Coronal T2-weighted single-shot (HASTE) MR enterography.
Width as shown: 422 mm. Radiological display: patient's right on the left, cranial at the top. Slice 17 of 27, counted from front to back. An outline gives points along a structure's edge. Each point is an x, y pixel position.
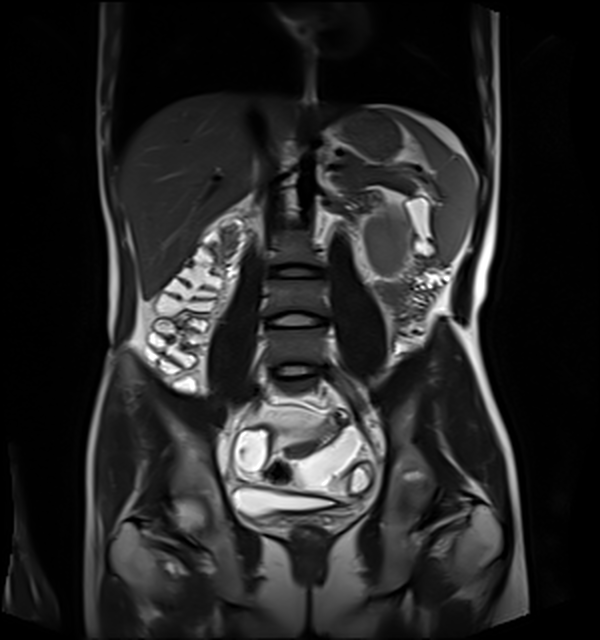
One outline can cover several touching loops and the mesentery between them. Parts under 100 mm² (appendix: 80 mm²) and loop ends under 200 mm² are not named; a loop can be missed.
Seen on this image: the stomach on the left side, the duodenum on the right side, the small intestine on both sides, the cecum on the right side, the ascending colon on the right side, the descending colon on the left side, the sigmoid colon and the rectum.
The stomach is seen at outline 360,110 381,110 397,122 403,136 403,147 395,159 370,161 349,143 340,141 338,134 344,120.
Duodenum: outline 240,202 243,202 245,221 251,230 249,243 239,260 237,275 233,279 224,279 220,264 228,240 221,233 216,235 216,226 220,216.
Small intestine, 5 separate parts: outline 188,318 203,318 209,324 207,333 197,343 188,341 180,333 182,322; outline 252,424 265,424 275,435 269,442 271,455 265,465 255,473 244,473 232,461 232,440 242,428; outline 322,388 327,388 332,404 343,406 349,412 351,421 361,432 361,443 355,457 341,473 319,487 308,487 296,483 294,462 298,458 286,457 282,448 304,440 323,440 309,452 313,454 323,448 336,433 326,427 325,411 312,411 302,405 304,400; outline 366,188 381,190 383,194 381,203 369,211 346,209 348,200; outline 414,258 424,264 437,262 445,266 449,281 439,290 425,315 394,315 378,295 374,284 378,280 395,278 412,265.
The cecum occupies outline 148,352 161,362 162,368 173,368 179,372 178,376 193,376 197,389 191,393 176,389 174,380 178,376 166,375 148,357.
The ascending colon occupies outline 210,230 227,240 219,264 223,287 209,315 190,315 179,324 183,345 197,356 197,363 183,371 162,367 162,362 151,351 146,351 146,336 156,317 152,309 154,298 192,257 200,240.
The descending colon appears in 2 parts: outline 400,314 427,317 422,317 419,322 423,328 421,339 410,345 409,349 396,353 394,320; outline 422,192 429,196 433,204 431,227 437,253 429,261 416,259 412,253 412,228 402,205 406,198.
The sigmoid colon appears in 2 parts: outline 278,458 283,458 291,468 291,477 283,487 274,487 262,479 262,470; outline 360,460 371,462 375,481 365,495 350,497 344,491 342,476 352,464.
The rectum lies at outline 296,526 317,526 325,532 325,537 315,545 300,545 290,537.